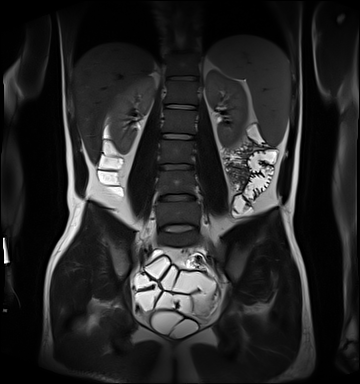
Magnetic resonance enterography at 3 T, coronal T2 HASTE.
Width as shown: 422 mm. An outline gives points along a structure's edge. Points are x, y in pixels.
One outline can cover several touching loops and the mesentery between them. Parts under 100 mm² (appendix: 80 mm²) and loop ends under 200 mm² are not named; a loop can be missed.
Seen on this image: the jejunum/ileum on both sides of the midline, the ascending colon to the right of the midline, the descending colon to the left of the midline, the sigmoid colon on both sides of the midline and the rectum.
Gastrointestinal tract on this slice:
- Jejunum/ileum: outline (137, 270) (154, 280) (161, 288) (161, 290) (155, 297) (155, 305) (151, 312) (143, 311) (134, 298) (134, 295) (138, 291) (138, 289) (134, 287) (132, 278); outline (193, 251) (197, 253) (200, 252) (205, 256) (211, 267) (212, 274) (207, 270) (194, 269) (191, 267) (184, 268) (178, 265) (178, 260) (182, 259) (187, 261) (188, 255); outline (245, 142) (251, 143) (253, 149) (263, 145) (273, 145) (280, 151) (279, 161) (275, 168) (271, 184) (254, 202) (247, 200) (246, 196) (237, 190) (235, 184) (231, 183) (223, 163) (223, 150) (234, 149)
- Ascending colon: outline (106, 126) (111, 141) (123, 159) (123, 163) (118, 171) (118, 181) (124, 190) (122, 197) (111, 193) (99, 182) (96, 176) (96, 165) (102, 151) (102, 136)
- Descending colon: outline (237, 193) (241, 193) (245, 196) (246, 200) (251, 204) (254, 210) (253, 214) (243, 214) (232, 207) (231, 199); outline (253, 122) (257, 124) (260, 134) (268, 144) (254, 146) (247, 138) (246, 128)
- Sigmoid colon: outline (157, 250) (161, 250) (162, 254) (169, 257) (170, 261) (179, 269) (184, 271) (205, 271) (218, 282) (221, 291) (221, 303) (216, 313) (209, 320) (202, 321) (194, 314) (191, 295) (174, 294) (166, 291) (157, 278) (146, 272) (145, 262); outline (232, 208) (235, 210) (240, 215) (243, 216) (242, 217) (238, 217) (237, 218) (233, 217) (230, 213) (230, 210)
- Rectum: outline (158, 309) (179, 311) (192, 321) (198, 323) (199, 328) (195, 333) (178, 340) (159, 334) (149, 323) (151, 313)